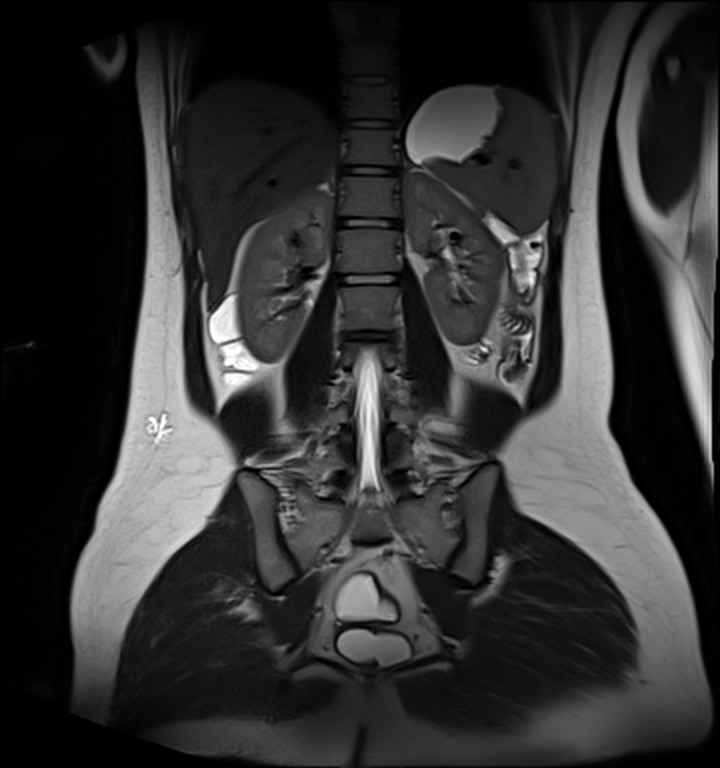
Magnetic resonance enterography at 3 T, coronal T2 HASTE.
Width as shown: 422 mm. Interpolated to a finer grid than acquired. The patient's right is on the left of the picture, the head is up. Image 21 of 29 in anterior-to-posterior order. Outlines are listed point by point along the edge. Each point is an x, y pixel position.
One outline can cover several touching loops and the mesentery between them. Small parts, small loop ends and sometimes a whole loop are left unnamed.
Seen on this image: the stomach, the small bowel on the left side, the ascending colon on the right side, the descending colon on the left side, the sigmoid colon and the rectum.
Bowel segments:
- Stomach: outline 452,84 493,86 501,102 499,125 491,139 463,163 436,161 414,165 404,153 404,126 428,94
- Small bowel: outline 506,300 514,308 529,313 525,314 521,331 504,335 496,323 496,314
- Ascending colon: outline 230,292 239,298 243,337 259,364 251,381 241,387 228,387 222,381 218,350 206,331 208,314
- Descending colon: outline 488,214 501,218 522,236 541,234 543,238 543,261 531,305 512,305 506,250 486,227; outline 526,318 533,320 531,361 523,377 517,381 500,381 496,377 496,364 502,344 506,338 526,331
- Sigmoid colon: outline 358,570 371,570 385,591 371,604 365,617 338,619 332,609 334,594 342,580
- Rectum: outline 382,592 389,592 399,602 401,617 389,627 409,638 413,655 387,669 348,663 334,651 338,620 365,618